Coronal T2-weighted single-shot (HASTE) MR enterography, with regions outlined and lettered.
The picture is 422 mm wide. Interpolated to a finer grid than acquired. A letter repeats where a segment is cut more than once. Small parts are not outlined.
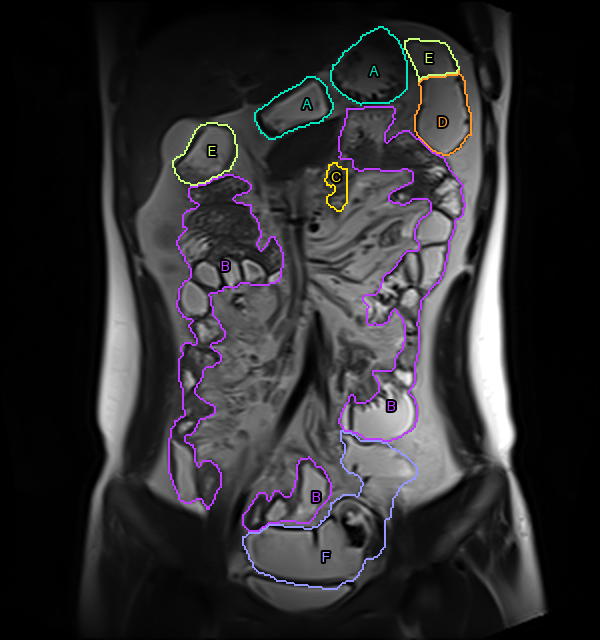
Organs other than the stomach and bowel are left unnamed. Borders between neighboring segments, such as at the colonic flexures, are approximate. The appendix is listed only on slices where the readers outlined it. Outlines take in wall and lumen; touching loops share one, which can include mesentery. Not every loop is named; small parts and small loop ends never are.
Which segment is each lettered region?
A: stomach
B: small intestine
C: duodenum
D: descending colon
E: transverse colon
F: sigmoid colon